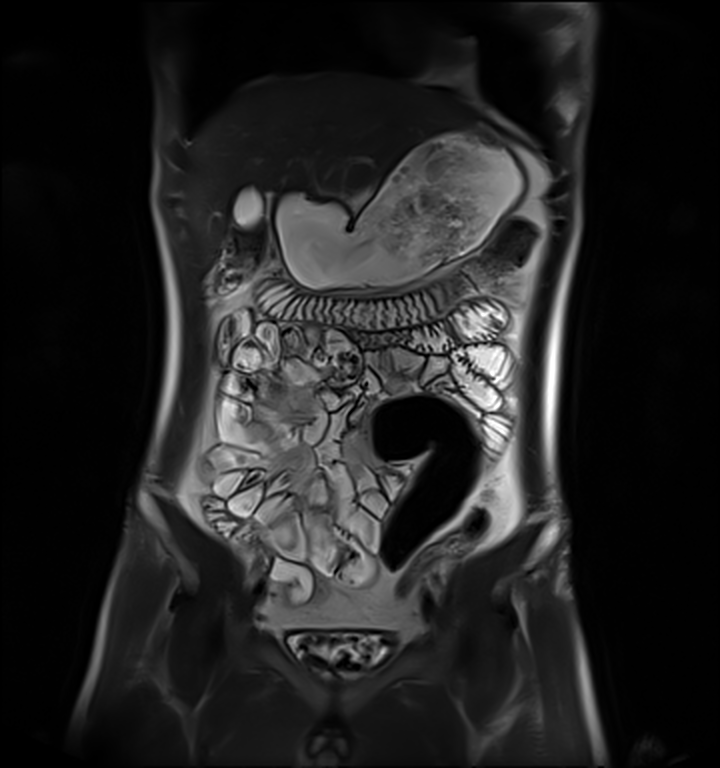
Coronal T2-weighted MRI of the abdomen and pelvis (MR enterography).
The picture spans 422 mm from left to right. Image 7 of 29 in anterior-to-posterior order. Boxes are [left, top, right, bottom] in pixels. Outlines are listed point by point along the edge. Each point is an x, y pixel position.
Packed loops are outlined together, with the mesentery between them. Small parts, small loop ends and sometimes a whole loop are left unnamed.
Seen on this image: the stomach on both sides of the midline, the small intestine on both sides of the midline, the transverse colon on both sides of the midline, the descending colon to the left of the midline and the sigmoid colon.
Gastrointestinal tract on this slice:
- Stomach: box [270, 128, 529, 291]
- Small intestine: outline 454,276 475,286 474,298 499,298 511,312 511,325 503,334 515,358 515,377 505,392 505,407 513,418 505,451 495,463 488,463 482,451 480,426 463,403 412,393 403,379 394,377 389,385 397,391 370,403 359,427 341,442 341,459 352,472 362,466 377,470 407,464 411,468 399,499 383,520 377,548 379,575 371,585 357,589 335,581 320,581 311,601 290,605 282,590 268,581 256,552 247,545 224,539 204,519 200,507 202,496 208,493 208,484 198,471 200,458 216,443 214,402 222,373 214,357 218,322 226,314 248,306 261,312 260,304 252,297 252,288 264,280 287,280 308,296 387,300 419,292, minus the area inside outline 288,386 309,388 319,404 319,411 301,423 274,417 274,408 and outline 298,446 307,446 311,450 315,464 303,493 292,489 292,478 285,469 268,469 274,450 289,452
- Transverse colon: outline 256,222 265,228 265,247 257,265 235,293 214,295 212,288 220,277 220,258 230,243 232,226 239,224 247,230; outline 510,216 531,220 539,230 537,241 527,263 515,275 492,285 485,295 478,295 476,286 458,275 458,266 477,256
- Descending colon: outline 476,506 481,506 489,512 491,525 487,535 473,551 464,553 432,549 440,538 452,530 457,530 466,514
- Sigmoid colon: outline 414,394 439,398 467,416 481,442 483,465 459,513 432,535 413,559 428,546 436,552 465,555 436,565 417,585 411,586 405,597 398,597 396,584 404,572 386,569 378,553 380,538 386,520 410,489 428,452 401,463 384,463 372,451 370,414 386,400